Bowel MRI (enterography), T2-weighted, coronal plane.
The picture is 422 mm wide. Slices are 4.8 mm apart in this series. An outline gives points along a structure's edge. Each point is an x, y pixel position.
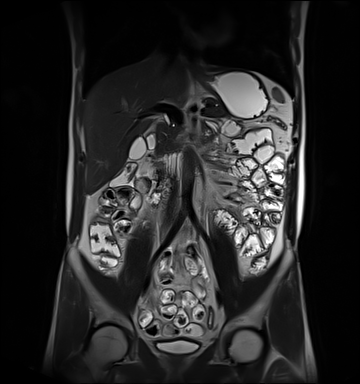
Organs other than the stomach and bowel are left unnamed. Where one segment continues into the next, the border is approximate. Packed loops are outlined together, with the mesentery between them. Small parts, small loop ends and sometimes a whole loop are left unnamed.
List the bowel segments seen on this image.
The slice passes through the stomach to the left of the midline, the duodenum on both sides of the midline, the small intestine on both sides of the midline, the cecum to the right of the midline, the ascending colon to the right of the midline, the transverse colon on both sides of the midline, the descending colon to the left of the midline and the sigmoid colon to the left of the midline.
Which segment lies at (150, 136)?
Duodenum.
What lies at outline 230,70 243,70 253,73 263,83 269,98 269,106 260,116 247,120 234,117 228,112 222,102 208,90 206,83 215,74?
Stomach.
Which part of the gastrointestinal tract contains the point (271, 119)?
Transverse colon.
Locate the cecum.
Outline 90,249 99,249 103,253 118,261 116,266 110,269 110,273 107,274 99,269 99,264 94,258.
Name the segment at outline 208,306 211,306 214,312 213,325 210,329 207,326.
Sigmoid colon.